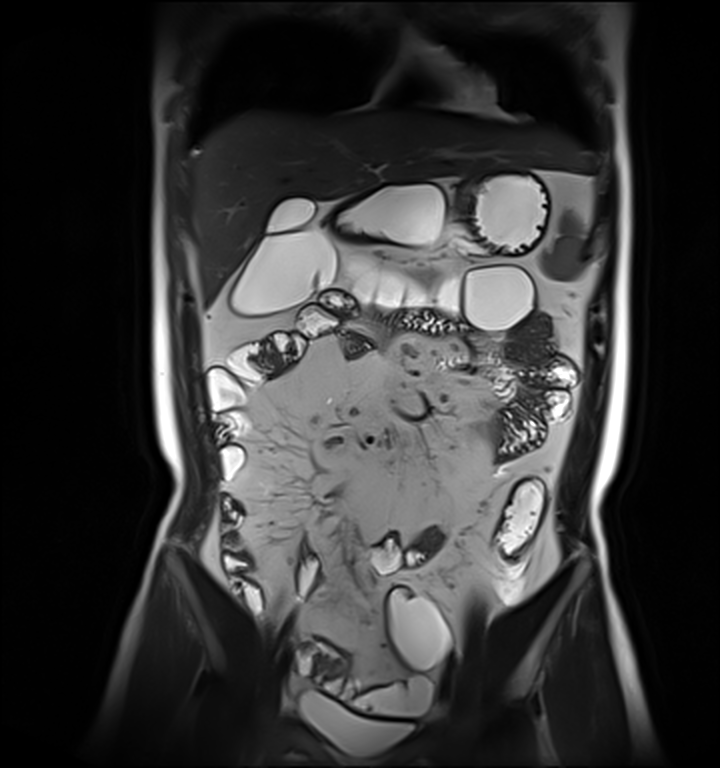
MR enterography, coronal T2-weighted HASTE.
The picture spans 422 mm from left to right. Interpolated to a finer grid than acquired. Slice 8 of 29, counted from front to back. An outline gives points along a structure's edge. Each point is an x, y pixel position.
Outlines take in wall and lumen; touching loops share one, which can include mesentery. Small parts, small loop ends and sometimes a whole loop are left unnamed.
The slice passes through the stomach, the small intestine on both sides of the midline, the ascending colon to the right of the midline, the transverse colon on both sides of the midline, the descending colon to the left of the midline and the sigmoid colon.
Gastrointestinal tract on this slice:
- Stomach: outline 480,168 527,170 545,182 551,196 551,215 543,239 527,255 464,257 453,251 426,251 387,243 360,245 324,231 324,218 336,204 388,182 437,182 453,204 456,184
- Small intestine: outline 328,288 347,290 362,308 386,314 404,308 433,308 452,320 465,322 490,342 501,342 512,326 534,312 549,314 559,351 579,368 579,383 571,392 569,415 549,426 547,439 539,449 522,455 501,477 494,477 498,468 492,459 490,424 502,402 479,371 442,369 438,365 450,353 456,341 453,337 404,331 383,351 374,349 355,361 346,361 336,336 324,335 309,344 293,369 249,390 245,411 251,429 237,440 247,450 247,461 231,481 222,481 212,441 204,372 214,364 223,364 226,356 244,342 259,340 274,330 293,328 296,312 304,304 315,302; outline 220,492 229,492 245,506 245,519 239,533 255,560 255,571 251,575 265,594 265,609 259,617 250,615 236,601 220,567; outline 312,636 323,636 351,652 351,673 364,686 425,674 435,686 429,709 421,715 360,713 318,693 292,669 292,646; outline 302,544 317,554 325,586 323,591 312,593 305,601 300,601 294,591 294,568; outline 432,524 437,524 447,536 435,557 415,569 400,569 391,575 378,575 372,569 368,559 370,546 388,530 397,530 401,543 409,544 418,532
- Ascending colon: outline 238,276 266,296 271,296 285,311 275,317 232,315 224,307 224,302
- Transverse colon: outline 294,228 323,230 337,250 339,269 327,289 286,311 279,301 245,277 234,278 266,234; outline 352,256 375,256 388,266 426,280 436,274 463,274 476,266 519,264 535,282 537,309 497,333 476,331 465,321 452,319 433,307 404,307 389,313 366,309 344,281 344,264
- Descending colon: outline 520,476 537,476 549,490 549,505 527,560 521,599 515,605 504,605 494,595 496,556 490,547 490,536 502,515 508,488
- Sigmoid colon: outline 394,584 405,584 416,592 429,594 439,604 451,626 451,653 441,665 427,673 406,669 388,643 384,631 384,596